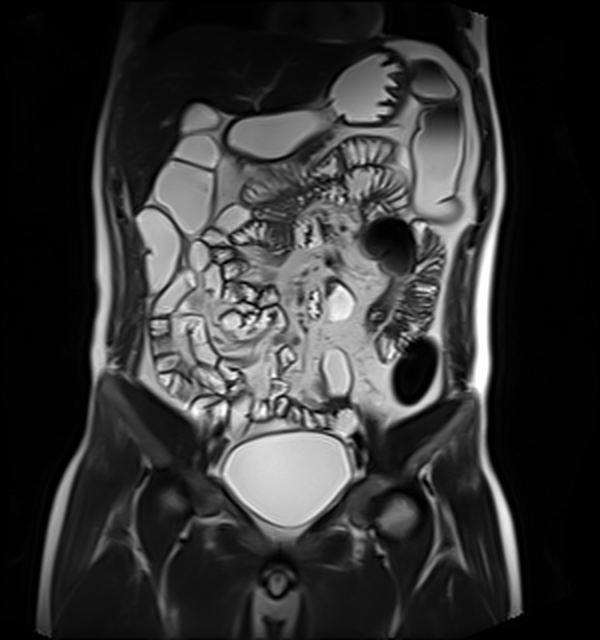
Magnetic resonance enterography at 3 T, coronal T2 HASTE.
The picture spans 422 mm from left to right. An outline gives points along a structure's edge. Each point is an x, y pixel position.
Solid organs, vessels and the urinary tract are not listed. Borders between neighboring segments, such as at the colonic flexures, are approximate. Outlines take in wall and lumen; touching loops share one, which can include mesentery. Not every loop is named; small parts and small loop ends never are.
Seen on this image: the stomach on both sides of the midline, the small bowel on both sides of the midline, the cecum on the patient's right, the ascending colon on the patient's right, the transverse colon on both sides of the midline, the descending colon on the patient's left and the sigmoid colon on the patient's left.
The stomach is seen at outline 382,46 395,48 407,70 407,95 395,121 373,129 346,127 338,123 319,141 306,145 289,159 271,163 246,165 241,159 222,151 220,134 230,118 270,110 317,108 326,99 326,84 340,70 362,52 379,50.
The small bowel appears in 4 parts: outline 210,228 221,230 233,253 247,262 247,271 235,277 252,288 273,288 289,312 287,329 281,341 289,342 299,334 299,343 295,346 293,361 287,366 287,393 296,402 299,400 310,408 324,400 359,404 367,421 365,431 357,441 346,441 319,429 298,429 293,421 277,417 263,425 252,425 239,439 230,435 228,422 223,419 211,431 202,431 202,426 190,417 186,400 174,397 156,385 146,325 150,304 166,289 178,268 188,263 186,246, excluding the area inside outline 200,278 203,290 201,297 206,302 219,300 225,306 221,313 215,314 215,319 221,331 232,342 259,342 264,334 273,338 269,350 271,355 267,373 271,378 271,385 267,390 267,397 262,399 257,391 252,393 248,389 246,370 254,365 254,360 245,355 218,353 214,349 214,338 208,331 206,316 192,313 192,308 186,303 and outline 174,310 175,317 179,322 179,327 183,330 183,337 185,338 185,353 187,354 187,359 191,363 188,363 184,359 180,350 172,341 172,326 174,324 168,318 174,313; outline 372,134 383,134 397,140 399,153 387,163 407,178 411,205 419,216 417,221 431,226 447,240 447,255 439,276 427,335 408,345 399,363 391,369 382,367 370,347 370,338 392,313 404,276 414,265 416,238 401,217 378,215 358,231 352,229 358,219 358,202 334,203 324,197 305,211 321,208 337,224 339,233 328,237 325,245 317,249 292,247 289,257 282,263 270,257 263,247 240,247 232,241 254,215 254,206 242,197 242,184 246,178; outline 300,286 305,288 306,296 312,288 319,286 327,302 325,313 319,321 310,323 305,320 309,331 302,329 298,321 298,312 304,315 304,302 298,303 294,299; outline 330,246 337,248 347,260 347,267 340,269 337,277 330,271 330,266 324,259 324,250.
The cecum lies at outline 170,258 177,260 177,271 159,295 153,299 146,297 144,264 148,260 161,262.
The ascending colon lies at outline 192,132 215,134 221,146 217,209 213,221 199,237 187,242 185,265 178,265 175,257 161,261 146,259 144,242 134,227 132,216 144,207 144,198 152,191 176,142.
The transverse colon lies in 2 separate regions: outline 234,202 251,206 251,219 237,233 228,235 221,229 212,227 212,222 220,210; outline 424,56 435,56 445,71 457,80 461,88 457,101 412,101 408,89 408,62.
The descending colon lies at outline 460,94 465,118 465,161 457,181 463,215 449,223 424,223 412,205 412,158 408,149 418,119 418,106 424,102 457,102.
The sigmoid colon lies in 4 separate regions: outline 334,344 347,350 351,362 355,391 349,401 326,399 322,393 320,360 324,352; outline 330,278 339,278 353,286 357,296 355,319 328,319 324,315 328,307 324,280; outline 378,216 401,218 411,228 415,253 413,265 399,286 393,309 377,329 368,331 364,314 368,304 382,293 386,276 373,259 358,253 358,236; outline 428,336 439,344 439,361 433,381 417,401 402,405 394,401 390,393 392,368 400,363 408,346 418,338.